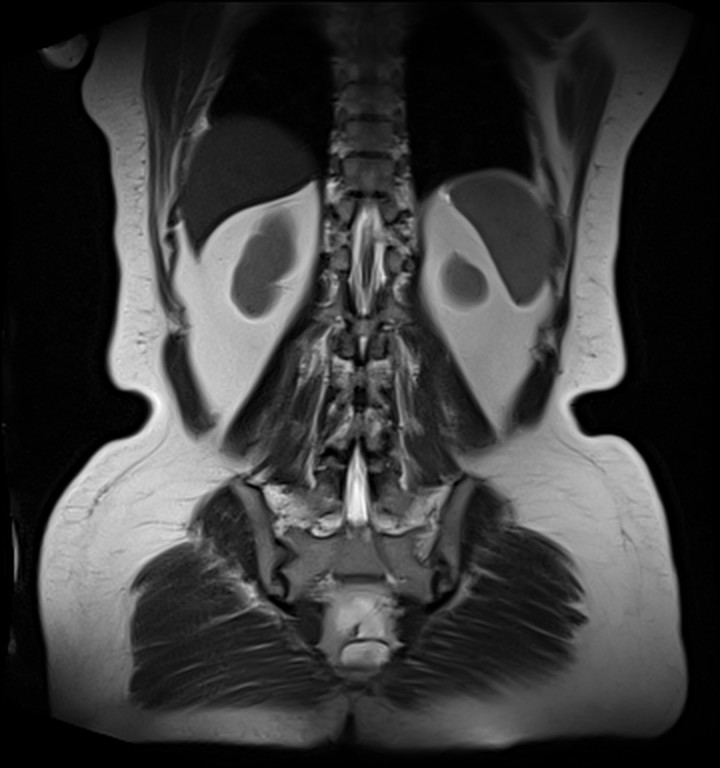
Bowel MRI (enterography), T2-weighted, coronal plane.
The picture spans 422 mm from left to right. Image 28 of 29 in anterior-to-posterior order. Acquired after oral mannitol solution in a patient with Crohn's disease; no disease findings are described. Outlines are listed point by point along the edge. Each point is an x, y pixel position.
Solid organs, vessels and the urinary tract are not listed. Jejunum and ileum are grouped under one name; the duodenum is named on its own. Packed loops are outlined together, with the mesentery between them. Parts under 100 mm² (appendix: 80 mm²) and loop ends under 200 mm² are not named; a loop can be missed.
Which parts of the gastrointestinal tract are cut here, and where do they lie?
Seen on this image: the sigmoid colon and the rectum.
Sigmoid colon: outline 350,596 379,596 385,602 385,615 364,621 347,633 334,633 330,629 332,614 336,606.
The rectum occupies outline 374,618 385,622 389,663 373,669 344,667 338,659 340,646 356,635 352,633 354,628.